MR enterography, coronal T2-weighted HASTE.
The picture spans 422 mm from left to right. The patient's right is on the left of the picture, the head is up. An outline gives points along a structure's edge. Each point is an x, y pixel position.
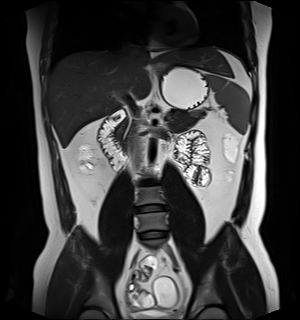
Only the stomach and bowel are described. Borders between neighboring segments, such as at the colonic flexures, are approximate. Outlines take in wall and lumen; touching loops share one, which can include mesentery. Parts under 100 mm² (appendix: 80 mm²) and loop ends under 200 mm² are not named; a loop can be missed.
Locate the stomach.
Outline (176, 65) (191, 67) (203, 74) (207, 80) (209, 87) (208, 96) (201, 104) (194, 108) (181, 110) (172, 107) (163, 100) (160, 94) (159, 78) (161, 74).
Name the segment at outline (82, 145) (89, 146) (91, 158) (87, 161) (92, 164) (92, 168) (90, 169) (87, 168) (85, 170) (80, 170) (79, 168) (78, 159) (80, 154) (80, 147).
Ascending colon.
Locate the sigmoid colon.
Outline (164, 275) (169, 276) (174, 280) (179, 292) (179, 299) (177, 303) (168, 309) (158, 307) (155, 304) (155, 299) (152, 294) (152, 283) (154, 279).
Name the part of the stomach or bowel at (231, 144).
Descending colon.
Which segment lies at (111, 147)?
Duodenum.
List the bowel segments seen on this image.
Seen on this image: the stomach, the duodenum on the right side, the small bowel on both sides, the ascending colon on the right side, the descending colon on the left side and the sigmoid colon.